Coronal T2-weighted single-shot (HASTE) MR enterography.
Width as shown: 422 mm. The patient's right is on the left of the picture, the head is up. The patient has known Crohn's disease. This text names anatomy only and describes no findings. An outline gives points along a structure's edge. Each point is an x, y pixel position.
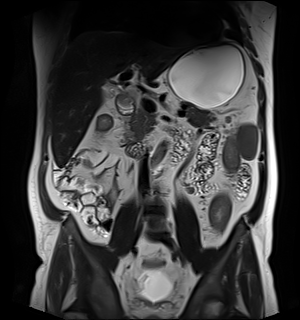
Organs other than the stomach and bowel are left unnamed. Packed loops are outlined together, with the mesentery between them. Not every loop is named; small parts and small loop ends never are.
The stomach occupies outline (224, 42) (236, 46) (241, 51) (244, 59) (245, 76) (237, 93) (227, 102) (212, 108) (200, 108) (175, 95) (169, 86) (167, 79) (167, 72) (173, 62) (180, 55) (191, 49) (216, 45).
The duodenum appears in 2 parts: outline (119, 93) (129, 93) (133, 97) (135, 109) (131, 115) (129, 127) (134, 133) (134, 136) (138, 141) (142, 143) (147, 142) (149, 146) (152, 148) (150, 152) (138, 159) (128, 156) (124, 150) (124, 144) (126, 141) (124, 116) (117, 111) (115, 106) (115, 98); outline (162, 125) (165, 125) (171, 128) (174, 126) (181, 127) (182, 132) (174, 143) (174, 141) (161, 128).
The small bowel lies in 3 separate regions: outline (83, 149) (94, 149) (100, 150) (102, 152) (109, 152) (112, 155) (116, 155) (118, 157) (117, 163) (111, 168) (106, 169) (97, 178) (94, 178) (91, 174) (93, 169) (81, 160) (69, 170) (73, 176) (78, 176) (94, 185) (101, 185) (105, 195) (110, 191) (113, 180) (115, 178) (118, 193) (111, 208) (110, 215) (112, 217) (112, 222) (107, 237) (100, 237) (94, 233) (81, 219) (79, 213) (81, 213) (81, 211) (75, 211) (65, 205) (60, 198) (60, 192) (53, 186) (51, 181) (53, 173) (52, 162) (55, 161) (59, 168) (64, 168) (69, 161) (75, 157) (75, 154); outline (186, 129) (191, 129) (197, 132) (198, 134) (201, 133) (203, 130) (216, 130) (220, 134) (216, 148) (216, 159) (219, 166) (214, 170) (213, 174) (207, 180) (210, 184) (216, 185) (217, 188) (204, 194) (203, 196) (188, 193) (183, 182) (185, 172) (197, 160) (196, 155) (199, 145) (198, 139) (191, 141) (190, 150) (180, 164) (174, 167) (170, 166) (173, 146); outline (244, 163) (247, 163) (251, 166) (251, 189) (245, 199) (239, 200) (233, 194) (235, 188) (234, 182) (237, 176) (237, 170).
Ascending colon: outline (101, 114) (108, 114) (113, 119) (112, 126) (108, 130) (101, 131) (96, 128) (97, 117).
The descending colon lies in 2 separate regions: outline (220, 191) (227, 192) (231, 197) (232, 210) (227, 218) (221, 217) (208, 211) (208, 206) (212, 198); outline (228, 137) (232, 138) (235, 148) (240, 157) (240, 164) (238, 168) (233, 172) (229, 172) (223, 167) (223, 146).
Sigmoid colon, 2 separate parts: outline (156, 253) (160, 253) (161, 256) (167, 262) (169, 262) (166, 267) (151, 269) (141, 266) (144, 257) (151, 256); outline (208, 213) (221, 218) (228, 219) (226, 227) (223, 230) (219, 231) (212, 226) (209, 223).